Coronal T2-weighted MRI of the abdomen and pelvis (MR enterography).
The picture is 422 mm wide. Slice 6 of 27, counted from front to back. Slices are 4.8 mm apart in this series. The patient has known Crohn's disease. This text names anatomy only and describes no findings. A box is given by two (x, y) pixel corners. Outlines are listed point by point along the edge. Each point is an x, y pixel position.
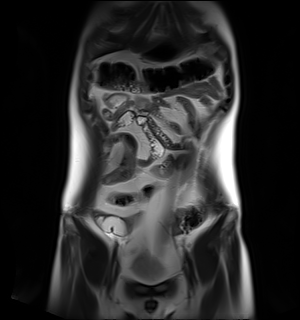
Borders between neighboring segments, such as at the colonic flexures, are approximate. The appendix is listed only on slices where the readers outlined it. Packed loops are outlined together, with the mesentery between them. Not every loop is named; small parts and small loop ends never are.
Seen on this image: the stomach, the small intestine (jejunum and ileum) on both sides of the midline, the transverse colon on both sides of the midline and the sigmoid colon on the patient's left.
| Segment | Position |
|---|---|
| stomach | box (142, 38)-(186, 61) |
| small intestine (jejunum and ileum) | outline (94, 210) (101, 211) (105, 214) (116, 215) (122, 218) (128, 218) (135, 215) (140, 211) (145, 211) (146, 212) (143, 214) (144, 215) (142, 220) (138, 226) (132, 229) (128, 234) (124, 236) (117, 236) (111, 231) (103, 231) (94, 222) (91, 215) (92, 211); outline (212, 77) (216, 78) (221, 87) (222, 98) (214, 99) (213, 97) (210, 96) (210, 104) (204, 105) (198, 99) (189, 97) (195, 110) (194, 123) (192, 127) (188, 123) (188, 115) (186, 111) (181, 104) (176, 101) (177, 96) (183, 95) (180, 93) (165, 96) (163, 99) (169, 104) (169, 106) (160, 106) (158, 110) (161, 111) (162, 116) (165, 119) (177, 123) (180, 127) (181, 133) (177, 133) (168, 125) (164, 124) (162, 121) (151, 116) (155, 123) (174, 143) (178, 143) (183, 137) (188, 137) (189, 140) (192, 141) (192, 145) (195, 149) (195, 156) (189, 165) (183, 170) (178, 171) (175, 167) (171, 174) (164, 178) (153, 174) (150, 169) (155, 165) (160, 164) (169, 154) (171, 154) (175, 159) (178, 154) (186, 155) (189, 150) (188, 148) (186, 150) (166, 148) (161, 157) (157, 158) (145, 167) (142, 167) (135, 163) (135, 166) (140, 168) (143, 172) (142, 173) (140, 171) (138, 173) (136, 172) (134, 177) (113, 184) (106, 184) (103, 182) (104, 177) (116, 169) (124, 158) (123, 144) (120, 141) (115, 141) (109, 146) (106, 146) (103, 144) (106, 139) (115, 134) (129, 134) (136, 144) (136, 161) (138, 159) (145, 160) (149, 156) (151, 149) (150, 142) (142, 127) (137, 124) (134, 120) (115, 130) (112, 129) (114, 121) (106, 119) (102, 114) (103, 109) (114, 111) (105, 103) (103, 99) (105, 94) (125, 94) (131, 101) (134, 101) (135, 95) (138, 94) (151, 102) (152, 97) (176, 92) (179, 89) (191, 84) (208, 81), excluding the area inside outline (132, 106) (133, 106) (133, 107) (137, 110) (137, 112) (136, 112) (133, 109) (130, 109) (129, 108); outline (155, 180) (162, 181) (164, 184) (147, 203) (135, 201) (125, 206) (119, 206) (107, 201) (108, 196) (113, 191) (134, 193) (136, 191) (140, 190) (146, 184) (151, 183) |
| transverse colon | box (94, 57)-(215, 93) |
| sigmoid colon | box (172, 204)-(206, 235) |